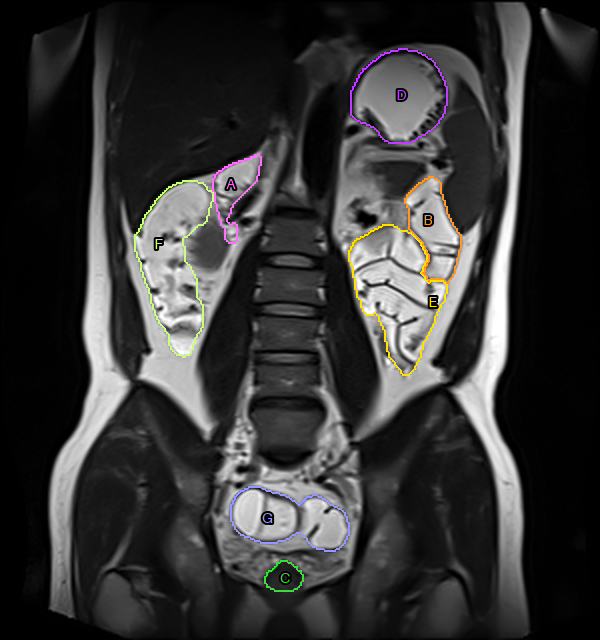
Bowel MRI (enterography), T2-weighted, coronal plane, with regions outlined and lettered.
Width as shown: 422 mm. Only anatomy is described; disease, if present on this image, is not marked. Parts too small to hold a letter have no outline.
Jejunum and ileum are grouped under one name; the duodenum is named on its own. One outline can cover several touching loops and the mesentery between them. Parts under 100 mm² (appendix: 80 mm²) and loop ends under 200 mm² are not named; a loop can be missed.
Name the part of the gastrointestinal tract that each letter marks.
A: duodenum
B: descending colon
C: rectum
D: stomach
E: jejunum/ileum
F: ascending colon
G: sigmoid colon